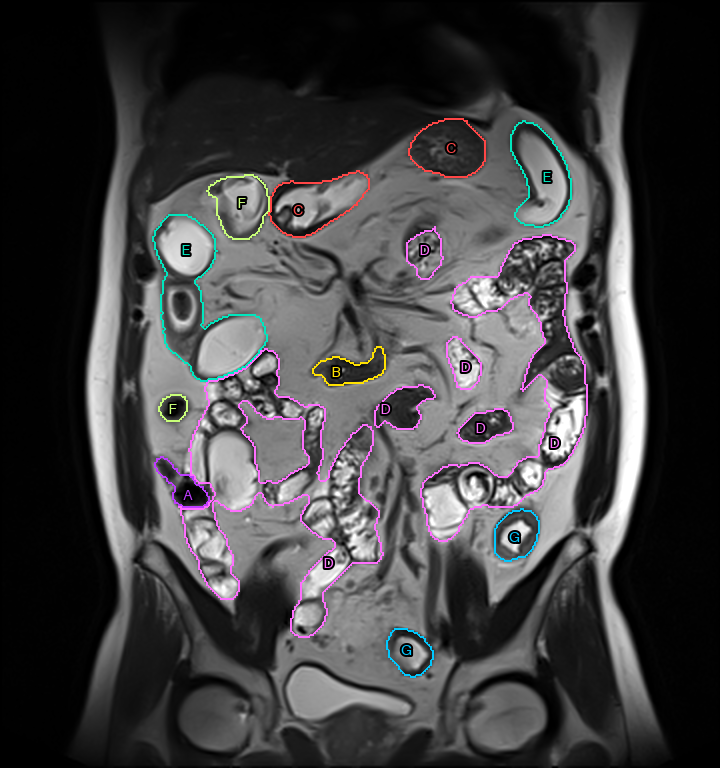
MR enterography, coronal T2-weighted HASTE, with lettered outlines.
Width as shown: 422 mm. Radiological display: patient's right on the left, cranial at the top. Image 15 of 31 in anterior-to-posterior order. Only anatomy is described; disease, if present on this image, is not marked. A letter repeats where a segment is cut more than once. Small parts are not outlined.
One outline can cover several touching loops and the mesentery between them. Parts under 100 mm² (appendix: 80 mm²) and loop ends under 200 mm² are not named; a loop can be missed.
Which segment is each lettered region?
A: cecum
B: duodenum
C: stomach
D: small intestine
E: transverse colon
F: ascending colon
G: sigmoid colon